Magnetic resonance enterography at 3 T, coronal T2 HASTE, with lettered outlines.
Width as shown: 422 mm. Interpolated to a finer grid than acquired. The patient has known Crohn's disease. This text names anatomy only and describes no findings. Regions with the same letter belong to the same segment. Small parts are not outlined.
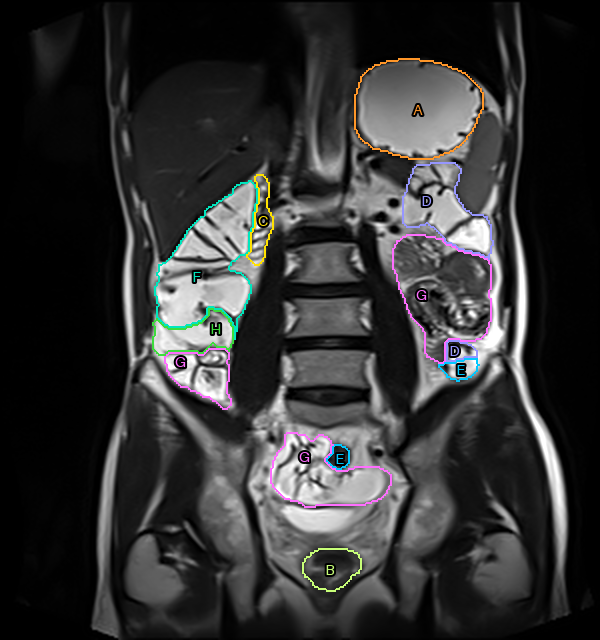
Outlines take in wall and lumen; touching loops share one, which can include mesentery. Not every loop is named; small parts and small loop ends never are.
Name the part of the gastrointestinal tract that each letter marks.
A: stomach
B: rectum
C: duodenum
D: descending colon
E: sigmoid colon
F: ascending colon
G: small intestine (jejunum and ileum)
H: cecum